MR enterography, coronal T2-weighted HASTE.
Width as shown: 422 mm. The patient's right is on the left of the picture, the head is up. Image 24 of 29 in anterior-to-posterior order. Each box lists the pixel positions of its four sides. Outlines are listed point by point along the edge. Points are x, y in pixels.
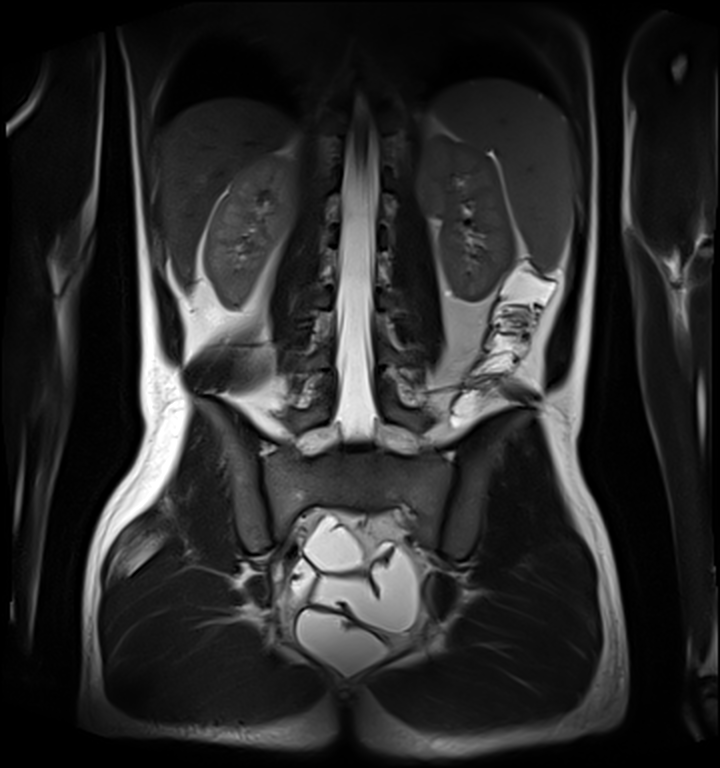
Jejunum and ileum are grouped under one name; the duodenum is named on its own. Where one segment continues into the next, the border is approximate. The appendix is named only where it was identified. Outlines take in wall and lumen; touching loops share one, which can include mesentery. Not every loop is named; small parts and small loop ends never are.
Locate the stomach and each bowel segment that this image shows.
This slice shows the small intestine on the patient's right, the descending colon on the patient's left, the sigmoid colon and the rectum.
The small intestine lies at outline (294, 558) (301, 558) (313, 568) (313, 583) (309, 595) (291, 613) (286, 613) (284, 600) (290, 576) (294, 575).
The descending colon is seen at outline (520, 258) (529, 258) (540, 274) (557, 282) (555, 295) (547, 307) (541, 308) (527, 355) (484, 391) (468, 413) (458, 403) (456, 392) (486, 333) (484, 316) (488, 302).
The sigmoid colon lies in 2 separate regions: box left=302, top=514, right=367, bottom=575; box left=368, top=540, right=421, bottom=633.
The rectum lies at outline (362, 570) (375, 588) (375, 619) (371, 621) (387, 634) (389, 657) (353, 677) (342, 677) (300, 651) (292, 635) (292, 622) (318, 576) (349, 576).